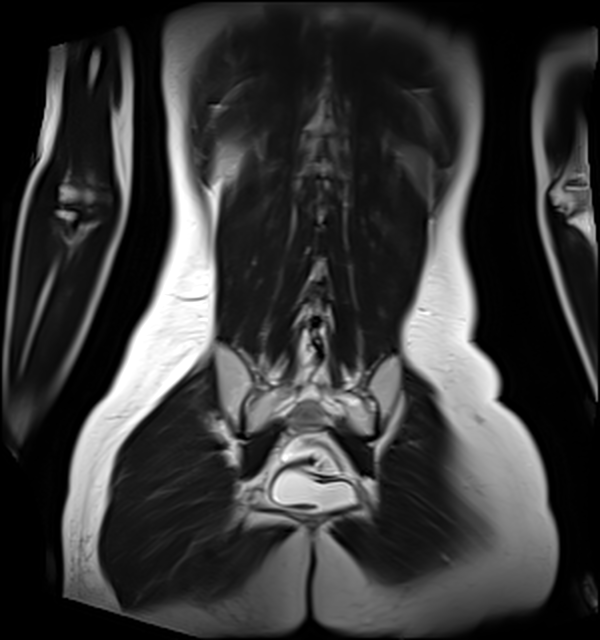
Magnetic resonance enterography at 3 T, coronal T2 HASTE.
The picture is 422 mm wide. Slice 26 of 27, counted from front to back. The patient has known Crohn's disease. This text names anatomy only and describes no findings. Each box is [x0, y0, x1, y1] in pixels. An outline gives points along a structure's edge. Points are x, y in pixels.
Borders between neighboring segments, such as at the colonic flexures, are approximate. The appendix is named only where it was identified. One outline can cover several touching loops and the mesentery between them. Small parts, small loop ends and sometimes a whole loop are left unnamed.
This slice shows the sigmoid colon and the rectum.
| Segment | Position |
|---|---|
| sigmoid colon | box [280, 436, 333, 463] |
| rectum | box [268, 454, 359, 513] |